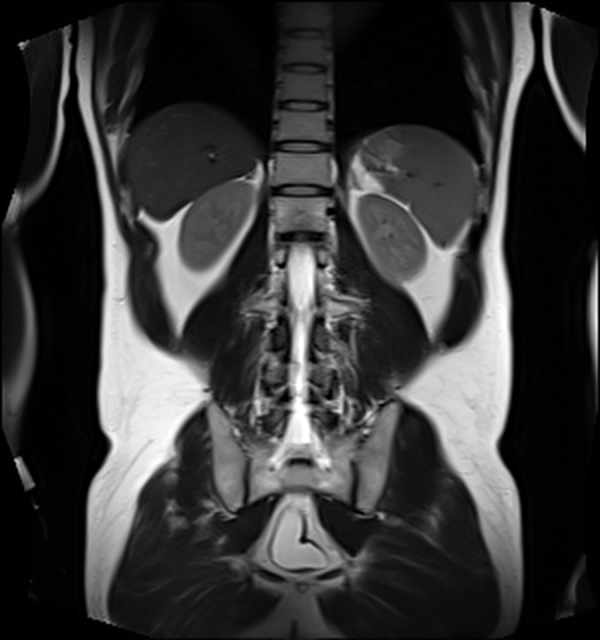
Bowel MRI (enterography), T2-weighted, coronal plane.
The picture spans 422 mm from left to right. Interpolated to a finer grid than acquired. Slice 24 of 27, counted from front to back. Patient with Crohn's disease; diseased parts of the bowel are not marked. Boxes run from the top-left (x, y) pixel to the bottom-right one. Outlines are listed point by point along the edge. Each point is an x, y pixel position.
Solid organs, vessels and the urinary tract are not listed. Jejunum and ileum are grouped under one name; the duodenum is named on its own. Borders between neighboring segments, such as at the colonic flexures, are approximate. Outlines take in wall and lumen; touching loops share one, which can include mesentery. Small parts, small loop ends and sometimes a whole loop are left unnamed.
This slice shows the stomach on the patient's left and the rectum.
The stomach is seen at box (366, 138) to (397, 165).
The rectum occupies box (266, 506) to (329, 573).